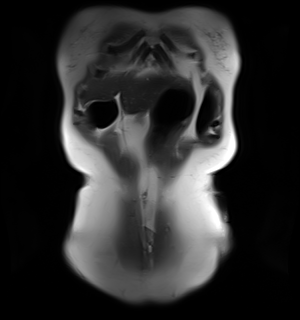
Coronal T2-weighted single-shot (HASTE) MR enterography: 7 slices, ordered from front to back.
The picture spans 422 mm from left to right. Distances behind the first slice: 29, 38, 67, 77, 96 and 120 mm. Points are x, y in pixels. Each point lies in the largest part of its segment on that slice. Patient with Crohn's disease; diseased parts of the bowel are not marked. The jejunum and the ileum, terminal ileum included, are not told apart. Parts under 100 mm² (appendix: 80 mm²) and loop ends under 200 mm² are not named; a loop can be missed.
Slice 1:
Stomach (171, 113), transverse colon (100, 114).
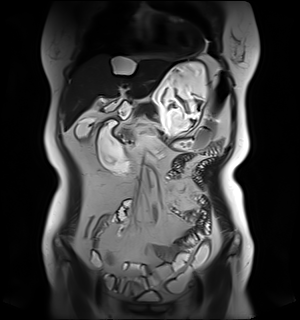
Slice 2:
Stomach (180, 97), duodenum (125, 109), small intestine (jejunum and ileum) (185, 256), appendix (87, 230), transverse colon (205, 135), sigmoid colon (176, 285).
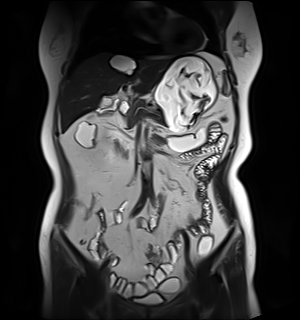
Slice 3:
Stomach (188, 89), duodenum (124, 106), small intestine (jejunum and ileum) (214, 159), transverse colon (183, 143), descending colon (226, 89), sigmoid colon (206, 242).
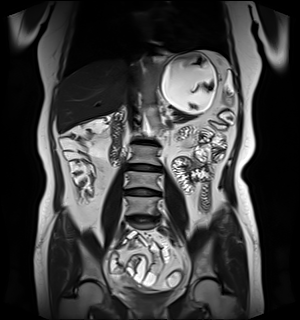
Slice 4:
Stomach (189, 82), duodenum (116, 153), small intestine (jejunum and ileum) (217, 139), ascending colon (83, 171), transverse colon (98, 147), descending colon (227, 116), sigmoid colon (173, 279).
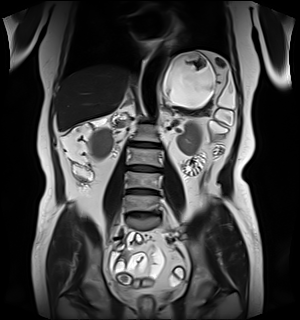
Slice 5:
Stomach (189, 81), duodenum (119, 115), small intestine (jejunum and ileum) (131, 265), cecum (82, 185), ascending colon (74, 143), descending colon (224, 117), sigmoid colon (132, 281), rectum (146, 303).
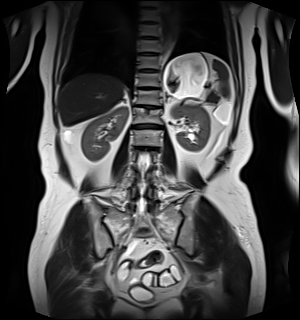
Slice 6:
Stomach (185, 76), small intestine (jejunum and ileum) (130, 247), descending colon (222, 112), sigmoid colon (171, 276), rectum (140, 293).
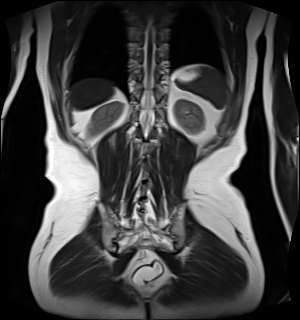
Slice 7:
Stomach (190, 73), rectum (142, 275).
In order along the tract: stomach on slices 1, 2, 3, 4, 5, 6 and 7; duodenum on slices 2, 3, 4 and 5; small intestine (jejunum and ileum) on slices 2, 3, 4, 5 and 6; appendix on slice 2; cecum on slice 5; ascending colon on slices 4 and 5; transverse colon on slices 1, 2, 3 and 4; descending colon on slices 3, 4, 5 and 6; sigmoid colon on slices 2, 3, 4, 5 and 6; rectum on slices 5, 6 and 7.